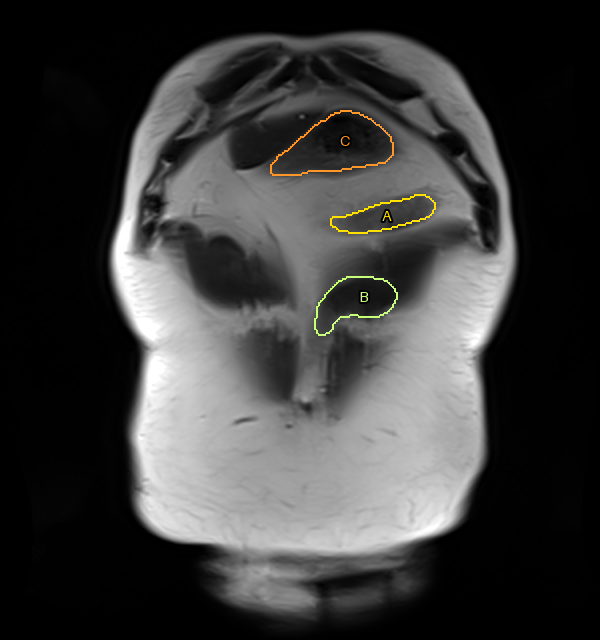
Magnetic resonance enterography at 3 T, coronal T2 HASTE, with lettered outlines.
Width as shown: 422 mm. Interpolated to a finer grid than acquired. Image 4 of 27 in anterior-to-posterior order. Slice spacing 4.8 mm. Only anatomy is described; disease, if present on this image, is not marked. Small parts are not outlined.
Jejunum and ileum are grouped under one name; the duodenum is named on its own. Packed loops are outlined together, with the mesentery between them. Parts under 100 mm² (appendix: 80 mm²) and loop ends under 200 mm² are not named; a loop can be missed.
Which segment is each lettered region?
A: transverse colon
B: sigmoid colon
C: stomach